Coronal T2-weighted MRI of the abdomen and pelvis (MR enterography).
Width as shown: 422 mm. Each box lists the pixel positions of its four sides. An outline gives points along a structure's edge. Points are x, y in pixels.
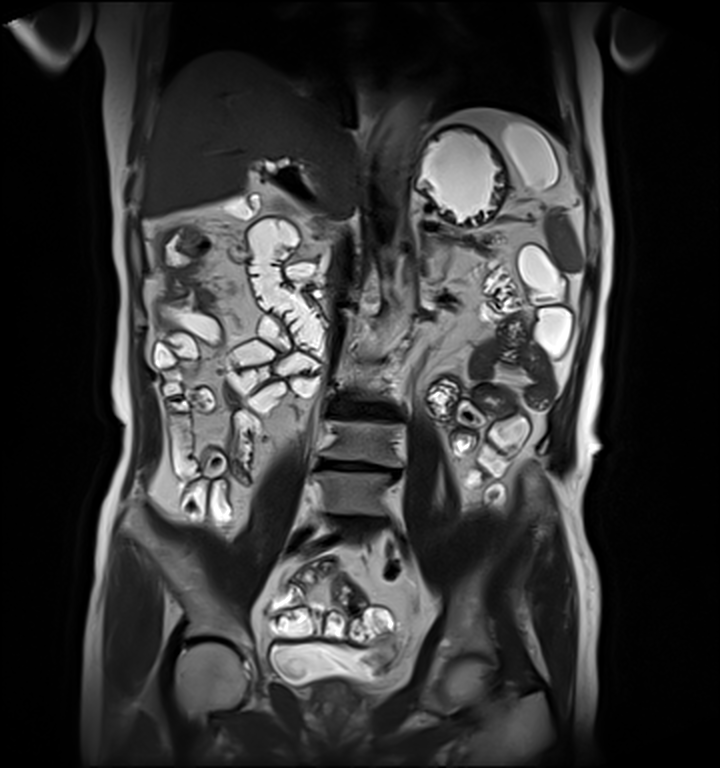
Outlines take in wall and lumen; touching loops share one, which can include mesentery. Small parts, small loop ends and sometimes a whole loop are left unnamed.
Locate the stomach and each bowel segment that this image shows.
The slice passes through the stomach on the left side, the duodenum, the small intestine on both sides, the ascending colon on the right side, the transverse colon on the right side, the descending colon on the left side and the sigmoid colon.
The stomach occupies box left=414, top=122, right=509, bottom=229.
The duodenum occupies outline (266, 214) (283, 214) (291, 218) (301, 232) (299, 247) (285, 264) (283, 273) (295, 286) (305, 307) (323, 322) (327, 338) (325, 363) (318, 363) (313, 355) (294, 347) (286, 328) (254, 305) (256, 298) (248, 289) (248, 278) (244, 273) (244, 262) (248, 257) (244, 249) (244, 230).
Small intestine, 3 separate parts: outline (262, 314) (271, 316) (287, 332) (296, 350) (321, 364) (321, 389) (309, 401) (298, 399) (290, 391) (279, 400) (275, 411) (261, 416) (261, 431) (253, 444) (251, 485) (242, 487) (231, 473) (223, 476) (231, 484) (229, 507) (233, 525) (229, 533) (220, 533) (211, 525) (196, 523) (180, 507) (166, 435) (168, 414) (160, 391) (160, 374) (152, 363) (152, 348) (154, 340) (163, 340) (176, 328) (189, 330) (199, 344) (197, 361) (179, 362) (186, 398) (196, 384) (209, 384) (215, 394) (215, 411) (211, 415) (200, 415) (189, 404) (193, 455) (199, 460) (208, 446) (228, 445) (232, 412) (222, 393) (226, 354) (238, 342) (252, 337) (256, 320); outline (326, 556) (335, 562) (333, 575) (325, 583) (308, 587) (301, 596) (301, 605) (311, 606) (318, 614) (341, 612) (355, 620) (372, 604) (379, 604) (397, 622) (391, 633) (365, 645) (324, 639) (317, 633) (309, 641) (280, 641) (268, 633) (270, 618) (262, 613) (264, 604) (285, 592) (290, 587) (288, 580) (304, 564); outline (492, 258) (505, 264) (509, 277) (517, 284) (523, 300) (523, 311) (517, 317) (527, 326) (525, 343) (539, 344) (547, 352) (557, 397) (547, 409) (530, 409) (522, 397) (522, 388) (530, 380) (517, 365) (510, 367) (498, 361) (493, 366) (495, 381) (515, 392) (519, 409) (511, 415) (490, 417) (489, 425) (479, 432) (473, 457) (460, 457) (450, 451) (450, 432) (458, 427) (456, 418) (441, 423) (430, 419) (424, 413) (422, 398) (432, 380) (444, 372) (453, 372) (461, 386) (459, 399) (470, 399) (476, 380) (468, 377) (466, 362) (480, 342) (492, 337) (492, 326) (478, 317) (480, 304) (492, 301) (482, 293) (486, 272) (474, 270).
The ascending colon lies at outline (178, 224) (187, 230) (179, 247) (203, 260) (199, 271) (191, 275) (215, 296) (209, 311) (223, 322) (223, 345) (210, 345) (183, 327) (166, 329) (163, 339) (154, 335) (154, 302) (166, 291) (166, 274) (158, 269) (154, 255) (154, 236).
The transverse colon occupies box left=180, top=222, right=211, bottom=257.
The descending colon lies in 3 separate regions: outline (520, 408) (531, 414) (531, 435) (511, 460) (507, 475) (499, 480) (507, 488) (505, 509) (492, 513) (482, 505) (482, 490) (464, 489) (462, 478) (474, 467) (484, 430) (492, 420) (511, 416); box left=500, top=122, right=561, bottom=193; box left=516, top=242, right=575, bottom=361.
Sigmoid colon: box left=330, top=572, right=369, bottom=617.